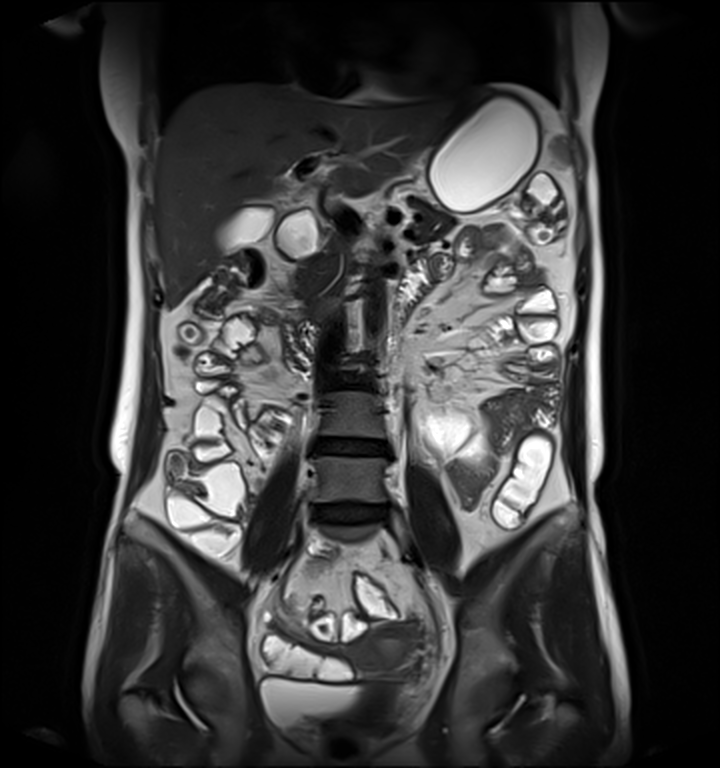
Bowel MRI (enterography), T2-weighted, coronal plane.
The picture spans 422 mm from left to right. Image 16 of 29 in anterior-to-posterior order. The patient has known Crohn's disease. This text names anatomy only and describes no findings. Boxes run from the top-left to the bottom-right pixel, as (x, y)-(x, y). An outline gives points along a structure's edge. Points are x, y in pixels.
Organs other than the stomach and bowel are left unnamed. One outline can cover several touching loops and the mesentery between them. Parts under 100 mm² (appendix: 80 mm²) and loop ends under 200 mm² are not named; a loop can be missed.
The slice passes through the stomach on the patient's left, the duodenum on both sides of the midline, the small intestine (jejunum and ileum) on both sides of the midline, the cecum on the patient's right, the ascending colon on the patient's right, the transverse colon on the patient's left, the descending colon on the patient's left and the sigmoid colon.
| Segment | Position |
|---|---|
| stomach | box (426, 90)-(543, 215) |
| duodenum | box (272, 206)-(325, 263); outline (278, 298) (297, 300) (303, 311) (319, 324) (315, 353) (311, 357) (300, 347) (294, 326) (280, 315) (276, 307); outline (416, 250) (427, 250) (431, 254) (429, 267) (437, 283) (413, 310) (403, 329) (393, 336) (393, 343) (386, 347) (394, 286) |
| small intestine (jejunum and ileum) | outline (166, 490) (177, 490) (200, 506) (203, 502) (212, 514) (226, 522) (239, 520) (240, 508) (243, 512) (245, 506) (243, 535) (237, 547) (225, 557) (210, 557) (198, 551) (168, 523) (164, 511); outline (248, 308) (267, 308) (277, 314) (293, 345) (311, 358) (311, 373) (302, 379) (284, 365) (279, 321) (262, 325) (257, 341) (265, 350) (267, 361) (257, 367) (238, 365) (235, 373) (252, 412) (262, 404) (275, 404) (291, 412) (293, 425) (285, 432) (273, 457) (262, 461) (254, 455) (248, 438) (226, 417) (225, 437) (233, 448) (233, 459) (239, 463) (222, 461) (206, 467) (194, 459) (188, 447) (192, 414) (202, 401) (202, 396) (194, 391) (192, 360) (208, 343) (204, 339) (208, 326) (223, 326) (230, 314); outline (266, 610) (279, 620) (290, 638) (345, 658) (355, 668) (355, 681) (349, 685) (324, 685) (270, 673) (260, 655) (260, 642) (268, 631) (262, 619); box (300, 594)-(371, 645); outline (488, 224) (505, 228) (502, 252) (507, 254) (514, 246) (531, 250) (557, 296) (561, 329) (555, 343) (561, 352) (563, 385) (557, 423) (547, 431) (532, 429) (524, 433) (511, 451) (499, 458) (495, 477) (481, 492) (477, 505) (468, 511) (460, 505) (446, 466) (452, 460) (461, 460) (479, 470) (492, 455) (478, 406) (484, 398) (514, 384) (498, 371) (510, 354) (488, 339) (486, 326) (498, 314) (511, 312) (518, 296) (490, 299) (482, 295) (480, 280) (490, 267) (491, 255) (458, 261) (453, 273) (438, 283) (430, 267) (430, 252) (447, 252) (464, 226) |
| cecum | outline (222, 462) (241, 464) (247, 480) (247, 495) (233, 519) (212, 513) (203, 501) (198, 503) (174, 489) |
| ascending colon | outline (172, 448) (179, 448) (186, 454) (190, 453) (189, 448) (193, 459) (209, 469) (173, 489) (166, 487) (164, 456); box (176, 322)-(203, 359); outline (244, 250) (257, 254) (265, 262) (269, 270) (267, 285) (246, 289) (237, 301) (220, 305) (219, 309) (229, 316) (227, 321) (216, 321) (211, 325) (200, 321) (196, 304) (202, 294) (214, 287) (218, 262) |
| transverse colon | outline (538, 170) (549, 172) (557, 180) (565, 199) (556, 199) (529, 229) (512, 233) (506, 208) |
| descending colon | outline (532, 430) (545, 430) (553, 436) (553, 465) (529, 517) (510, 519) (492, 509) (490, 500) (510, 471) (518, 440); outline (560, 198) (565, 200) (567, 208) (567, 227) (559, 237) (547, 245) (534, 247) (512, 235) (529, 230) |
| sigmoid colon | box (350, 570)-(399, 621); box (420, 412)-(491, 469) |